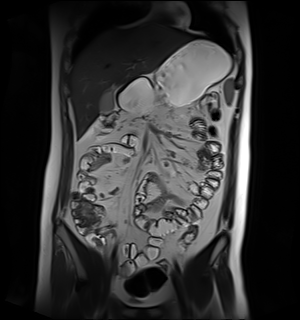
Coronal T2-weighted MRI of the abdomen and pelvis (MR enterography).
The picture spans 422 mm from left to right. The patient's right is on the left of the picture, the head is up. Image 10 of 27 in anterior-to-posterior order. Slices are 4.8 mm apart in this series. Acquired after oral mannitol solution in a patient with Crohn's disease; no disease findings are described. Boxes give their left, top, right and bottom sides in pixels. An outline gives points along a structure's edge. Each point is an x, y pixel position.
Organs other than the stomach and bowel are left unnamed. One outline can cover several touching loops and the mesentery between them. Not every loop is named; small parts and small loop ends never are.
The slice passes through the stomach on both sides, the small bowel on both sides, the cecum on the right side, the ascending colon on the right side, the transverse colon on both sides, the descending colon on the left side and the sigmoid colon.
Bowel segments:
- Stomach: outline (197, 38) (206, 38) (214, 41) (231, 54) (233, 67) (226, 77) (212, 86) (201, 98) (188, 105) (174, 108) (160, 106) (149, 113) (140, 115) (127, 112) (117, 105) (116, 93) (121, 87) (139, 76) (145, 76) (152, 80) (154, 72) (172, 52) (184, 43)
- Small bowel: outline (125, 134) (134, 134) (138, 138) (138, 144) (134, 155) (124, 164) (122, 161) (127, 158) (124, 154) (112, 153) (111, 160) (109, 162) (104, 163) (88, 173) (90, 176) (96, 179) (95, 184) (92, 186) (94, 192) (87, 192) (80, 196) (77, 187) (79, 181) (76, 176) (79, 170) (80, 158) (89, 150) (91, 146) (102, 145) (110, 142) (118, 143) (120, 138); outline (108, 225) (112, 226) (111, 228) (115, 234) (114, 236) (106, 236) (106, 244) (104, 246) (92, 246) (85, 240) (83, 236) (86, 235) (88, 232) (96, 231) (99, 227); outline (90, 203) (102, 205) (104, 207) (105, 213) (102, 218) (91, 211) (93, 206); outline (195, 117) (201, 118) (205, 121) (206, 139) (208, 141) (217, 141) (221, 145) (220, 152) (222, 154) (223, 167) (221, 170) (222, 178) (220, 180) (219, 186) (208, 201) (208, 205) (202, 210) (202, 217) (200, 219) (189, 225) (188, 227) (180, 226) (174, 232) (167, 234) (159, 247) (160, 252) (157, 258) (137, 268) (129, 276) (122, 276) (118, 273) (118, 267) (128, 259) (122, 253) (122, 246) (126, 243) (134, 243) (137, 249) (141, 251) (147, 244) (147, 239) (149, 236) (147, 232) (138, 228) (133, 221) (134, 196) (143, 177) (148, 172) (155, 173) (157, 175) (156, 176) (163, 183) (164, 182) (166, 193) (174, 195) (181, 201) (181, 204) (178, 204) (169, 199) (158, 211) (148, 210) (144, 213) (150, 219) (158, 219) (163, 216) (164, 210) (172, 207) (187, 208) (196, 196) (188, 189) (189, 183) (193, 181) (199, 183) (206, 176) (206, 171) (200, 170) (198, 168) (199, 159) (196, 153) (203, 146) (205, 141) (194, 138) (191, 134) (192, 129) (189, 126) (190, 120), not counting the area inside outline (149, 183) (154, 183) (156, 185) (160, 192) (160, 195) (150, 201) (145, 202) (147, 197) (147, 185)
- Cecum: outline (70, 206) (80, 206) (84, 209) (89, 211) (90, 210) (93, 214) (99, 216) (101, 218) (101, 221) (99, 223) (97, 229) (93, 231) (88, 231) (84, 235) (79, 234) (76, 228) (76, 222) (70, 211)
- Ascending colon: outline (72, 192) (77, 193) (80, 197) (82, 197) (83, 195) (87, 193) (94, 193) (96, 195) (96, 199) (93, 203) (89, 203) (92, 206) (91, 209) (89, 210) (82, 207) (81, 205) (70, 205) (70, 202) (72, 199)
- Transverse colon: outline (111, 111) (119, 112) (119, 115) (115, 120) (114, 127) (108, 134) (96, 136) (103, 124) (99, 117) (100, 114) (105, 116); outline (212, 91) (216, 91) (218, 93) (209, 100) (206, 112) (203, 113) (196, 109) (195, 106) (200, 99)
- Descending colon: box left=207, top=94, right=221, bottom=122
- Sigmoid colon: outline (163, 258) (166, 259) (169, 264) (166, 272) (167, 279) (157, 291) (151, 292) (144, 297) (134, 297) (125, 291) (123, 283) (128, 277) (143, 268) (156, 266) (156, 263); outline (191, 225) (198, 227) (197, 234) (191, 243) (187, 246) (186, 249) (184, 250) (179, 245) (178, 240)